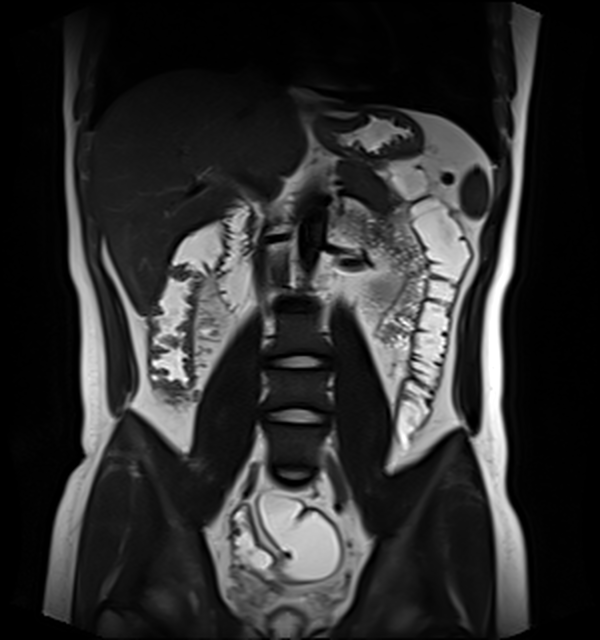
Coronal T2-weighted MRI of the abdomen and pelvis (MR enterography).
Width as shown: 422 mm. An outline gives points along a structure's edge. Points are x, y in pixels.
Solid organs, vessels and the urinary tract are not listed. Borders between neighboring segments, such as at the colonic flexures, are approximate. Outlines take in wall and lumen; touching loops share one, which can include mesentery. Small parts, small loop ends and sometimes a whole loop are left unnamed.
This slice shows the stomach to the left of the midline, the duodenum to the right of the midline, the small intestine (jejunum and ileum) on both sides of the midline, the cecum to the right of the midline, the ascending colon to the right of the midline, the transverse colon to the left of the midline, the descending colon to the left of the midline, the sigmoid colon and the rectum.
The stomach is seen at outline (370, 110) (397, 110) (411, 116) (423, 128) (423, 151) (411, 159) (400, 159) (383, 167) (342, 155) (338, 134) (349, 130) (364, 112).
The duodenum is seen at outline (236, 198) (247, 200) (255, 212) (251, 224) (251, 277) (257, 305) (245, 313) (232, 313) (226, 309) (216, 293) (214, 273) (224, 249) (220, 218).
The small intestine (jejunum and ileum) appears in 2 parts: outline (240, 504) (247, 504) (251, 508) (257, 537) (261, 545) (275, 556) (275, 565) (269, 575) (242, 569) (232, 561) (228, 520) (232, 510); outline (352, 210) (385, 218) (409, 236) (425, 258) (427, 279) (407, 349) (388, 347) (374, 335) (380, 314) (396, 299) (402, 280) (385, 263) (374, 259) (372, 252) (356, 239) (348, 225).
The cecum is seen at outline (162, 386) (185, 390) (189, 401) (181, 405) (168, 405) (156, 393).
The ascending colon occupies outline (210, 220) (219, 220) (221, 224) (223, 249) (215, 267) (195, 292) (195, 383) (189, 389) (162, 385) (154, 391) (146, 375) (146, 320) (156, 309) (156, 300) (168, 273) (168, 260) (176, 244) (188, 232).
The transverse colon occupies outline (400, 160) (417, 162) (427, 176) (427, 193) (413, 201) (406, 201) (390, 181) (388, 166).
Descending colon: outline (424, 194) (441, 198) (455, 210) (471, 244) (473, 259) (451, 310) (443, 377) (433, 400) (431, 417) (413, 434) (409, 449) (402, 449) (394, 431) (396, 394) (408, 373) (412, 334) (428, 279) (422, 246) (408, 223) (408, 206).
The sigmoid colon lies at outline (264, 490) (277, 490) (282, 494) (295, 496) (307, 506) (305, 523) (297, 530) (289, 545) (281, 551) (268, 541) (258, 523) (256, 496).
Rectum, 2 separate parts: outline (280, 606) (293, 606) (305, 614) (307, 623) (299, 637) (274, 639) (268, 633) (266, 616); outline (308, 508) (319, 508) (339, 528) (343, 561) (337, 573) (323, 581) (292, 585) (278, 575) (278, 558) (306, 523).